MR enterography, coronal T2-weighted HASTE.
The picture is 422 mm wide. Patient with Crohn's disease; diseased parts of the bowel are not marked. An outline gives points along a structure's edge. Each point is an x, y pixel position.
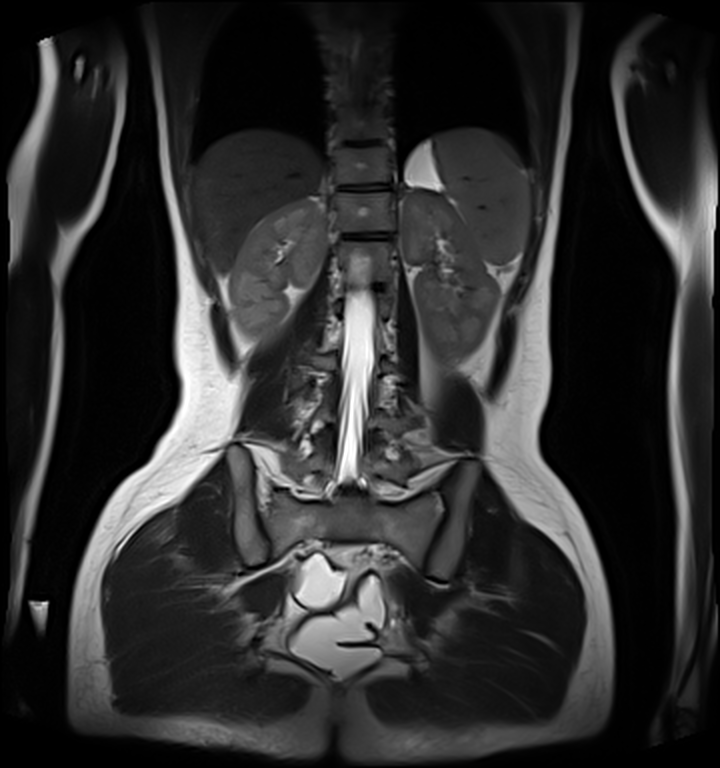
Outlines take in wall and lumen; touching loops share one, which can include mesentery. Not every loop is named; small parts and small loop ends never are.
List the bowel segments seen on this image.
The slice passes through the stomach on the left side, the sigmoid colon and the rectum.
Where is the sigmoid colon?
Outline 314,550 327,554 338,568 349,570 341,601 328,607 325,613 300,609 290,599 296,583 294,554 305,556.
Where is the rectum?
Outline 368,568 379,574 387,604 387,625 375,640 383,648 383,659 341,683 334,683 311,663 298,661 284,647 284,636 306,614 325,614 328,608 341,604 358,574.
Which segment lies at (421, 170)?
Stomach.